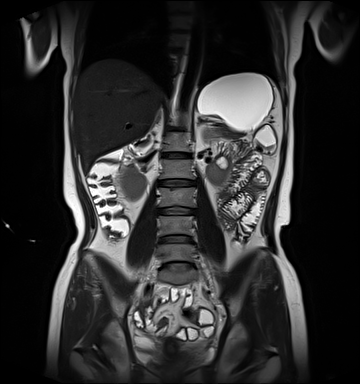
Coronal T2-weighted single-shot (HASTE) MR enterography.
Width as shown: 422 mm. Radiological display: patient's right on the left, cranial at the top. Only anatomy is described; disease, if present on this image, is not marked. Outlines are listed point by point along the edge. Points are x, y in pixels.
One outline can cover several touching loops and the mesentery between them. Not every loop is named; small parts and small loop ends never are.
{"stomach": "outline (236, 71) (255, 71) (266, 76) (271, 82) (274, 91) (272, 107) (263, 122) (250, 134) (238, 132) (230, 128) (217, 117) (202, 116) (196, 109) (196, 96) (203, 85)", "duodenum": "outline (153, 129) (156, 136) (156, 140) (151, 152) (144, 156) (138, 156) (130, 164) (124, 165) (124, 147) (142, 136) (147, 131)", "jejunum/ileum": "outline (169, 287) (188, 287) (194, 294) (194, 301) (191, 307) (182, 308) (182, 296) (175, 302) (160, 305) (156, 309) (151, 320) (154, 322) (164, 316) (169, 318) (170, 324) (168, 329) (156, 340) (157, 346) (153, 356) (154, 358) (144, 365) (134, 351) (131, 332) (126, 323) (127, 311) (131, 306) (134, 306) (135, 308) (137, 306) (147, 311) (151, 302) (157, 299); outline (187, 325) (194, 326) (198, 329) (212, 326) (214, 332) (209, 339) (199, 338) (188, 343) (182, 342) (172, 337) (180, 328); outline (228, 139) (247, 139) (254, 143) (255, 147) (262, 152) (260, 162) (269, 169) (271, 175) (271, 180) (265, 189) (265, 206) (257, 221) (255, 230) (251, 234) (243, 230) (239, 220) (235, 222) (231, 230) (226, 229) (219, 212) (216, 197) (218, 191) (229, 178) (232, 166) (226, 155) (221, 152) (214, 153) (208, 145) (208, 142) (210, 140) (222, 141)", "cecum": "outline (108, 233) (114, 233) (119, 236) (119, 242) (113, 244) (106, 239) (105, 236)", "ascending colon": "outline (121, 147) (123, 162) (114, 178) (113, 184) (117, 194) (116, 199) (123, 205) (123, 210) (130, 222) (129, 233) (122, 238) (114, 232) (103, 234) (100, 230) (94, 203) (85, 179) (93, 162)", "descending colon": "outline (237, 221) (240, 222) (242, 230) (250, 235) (250, 240) (246, 244) (244, 249) (236, 248) (232, 246) (230, 242) (236, 234) (235, 224); outline (265, 123) (272, 125) (277, 137) (277, 149) (272, 154) (265, 154) (256, 146) (253, 140) (254, 132)", "sigmoid colon": "outline (197, 307) (208, 308) (214, 313) (216, 319) (213, 325) (201, 327) (185, 319) (181, 313) (182, 310)", "rectum": "outline (184, 361) (188, 363) (188, 366) (181, 371) (176, 381) (170, 382) (162, 376) (163, 372) (172, 365)"}